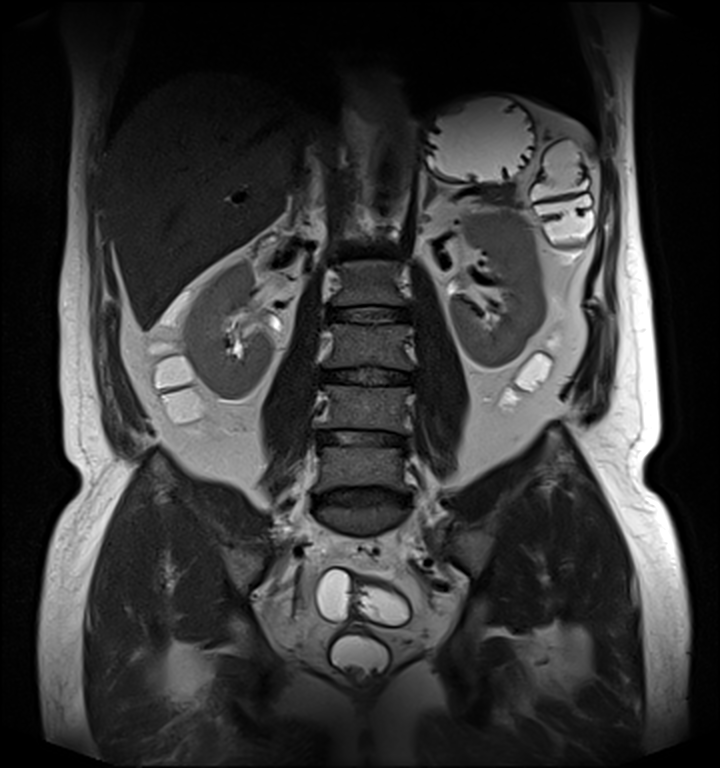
Coronal T2-weighted MRI of the abdomen and pelvis (MR enterography).
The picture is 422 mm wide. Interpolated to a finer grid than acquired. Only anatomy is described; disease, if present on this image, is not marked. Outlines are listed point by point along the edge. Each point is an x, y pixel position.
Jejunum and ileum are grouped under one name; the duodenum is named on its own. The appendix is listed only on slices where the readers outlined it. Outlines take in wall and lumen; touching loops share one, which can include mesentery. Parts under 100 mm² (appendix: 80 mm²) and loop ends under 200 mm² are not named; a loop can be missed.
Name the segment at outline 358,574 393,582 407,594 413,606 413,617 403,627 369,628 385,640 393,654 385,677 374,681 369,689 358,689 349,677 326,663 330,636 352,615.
Rectum.
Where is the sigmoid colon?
Outline 328,564 349,564 357,572 351,615 339,629 324,619 314,605 316,580 326,569 322,566.
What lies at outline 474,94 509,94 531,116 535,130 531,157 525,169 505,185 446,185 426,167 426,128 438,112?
Stomach.
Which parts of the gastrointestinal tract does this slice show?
This slice shows the stomach on the left side, the ascending colon on the right side, the transverse colon on the left side, the descending colon on the left side, the sigmoid colon and the rectum.